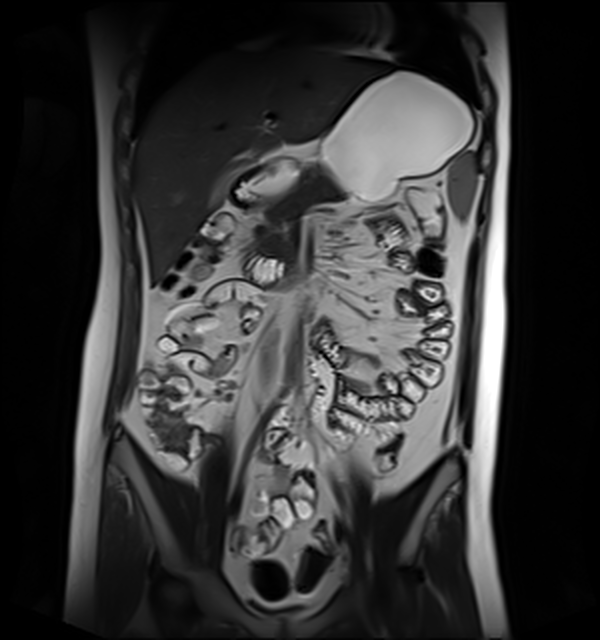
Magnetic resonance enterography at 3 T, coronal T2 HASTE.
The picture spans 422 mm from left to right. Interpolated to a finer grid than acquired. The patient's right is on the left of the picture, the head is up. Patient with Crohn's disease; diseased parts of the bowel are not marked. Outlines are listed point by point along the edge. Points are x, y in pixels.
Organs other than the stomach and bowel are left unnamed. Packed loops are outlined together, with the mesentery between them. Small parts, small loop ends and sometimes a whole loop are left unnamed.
This slice shows the stomach on both sides of the midline, the duodenum, the small bowel on both sides of the midline, the appendix on the patient's right, the cecum on the patient's right, the ascending colon on the patient's right, the transverse colon on the patient's right, the descending colon on the patient's left and the sigmoid colon.
The stomach lies in 2 separate regions: outline 274,156 297,156 303,162 301,179 287,193 269,203 247,211 236,207 230,201 230,188 236,178; outline 398,68 423,72 463,96 475,114 475,133 471,143 435,175 404,185 385,203 366,205 338,187 330,170 318,157 318,142 364,84.
The duodenum is seen at outline 246,246 251,246 266,256 281,258 288,266 297,270 295,281 287,287 273,289 260,289 248,283 240,265 240,250.
Small bowel, 4 separate parts: outline 226,278 243,278 252,288 255,286 253,289 263,302 263,313 257,327 249,335 244,335 240,329 240,304 237,301 228,301 213,310 219,321 203,334 203,341 197,349 210,358 217,358 226,344 235,344 237,361 223,377 210,379 189,369 184,371 179,363 168,361 156,347 156,340 166,331 164,318 170,308 180,302 197,302 212,284; outline 162,394 179,394 180,396 185,396 185,403 187,404 185,415 176,415 173,411 160,405; outline 414,278 441,282 445,299 451,306 451,351 443,362 441,383 427,392 407,421 399,422 399,433 389,443 378,447 380,444 375,435 358,435 347,449 331,457 322,457 315,468 315,513 284,531 279,545 271,553 253,559 234,553 230,549 232,530 236,526 253,530 268,515 265,507 256,511 260,505 258,494 262,490 270,494 285,494 290,483 291,473 280,479 276,466 262,461 258,455 270,412 280,404 287,404 293,414 291,431 309,440 316,448 326,443 324,418 314,417 310,411 310,400 316,389 316,382 306,365 312,353 312,328 318,320 327,318 342,346 379,358 379,367 358,361 341,370 344,376 365,382 369,391 377,394 378,374 403,372 408,362 400,355 400,350 413,348 422,337 424,322 419,317 404,317 394,307 396,290 407,288; outline 376,214 395,214 405,224 409,232 405,245 413,256 413,273 408,275 388,265 386,252 376,245 374,234 364,223 368,216.
Appendix: outline 202,434 219,434 220,436 223,436 227,440 227,447 225,449 223,447 218,447 213,441 202,443 198,439.
Cecum: outline 140,402 159,402 160,408 163,406 176,416 185,416 186,422 201,426 205,433 197,439 202,444 207,442 203,453 190,461 154,447 150,441 152,428 144,421.
The ascending colon lies in 2 separate regions: outline 162,362 179,364 193,384 191,391 187,395 162,393 159,401 138,401 136,378 140,370 146,366 155,370; outline 200,236 216,242 222,238 229,238 231,241 209,275 203,279 187,278 197,284 191,297 178,297 175,293 162,291 160,280 172,269 180,252 199,240.
The transverse colon occupies outline 220,212 229,212 239,220 233,228 231,239 222,237 216,241 202,237 200,234 206,222 213,220.
The descending colon lies in 2 separate regions: outline 400,432 405,434 405,439 395,457 391,455 378,455 376,457 374,455 376,448 389,444 392,438; outline 410,186 433,188 443,198 447,227 445,249 441,255 447,263 441,277 424,275 416,267 416,256 422,247 422,240 418,233 418,224 404,201 404,192.
Sigmoid colon, 2 separate parts: outline 320,518 327,520 333,561 317,587 307,595 300,595 292,589 283,601 277,603 268,603 258,597 250,583 250,562 258,558 275,558 287,568 289,579 293,580 302,548 308,544 320,545 312,535 312,528; outline 378,456 391,456 397,463 391,471 380,473 376,467.